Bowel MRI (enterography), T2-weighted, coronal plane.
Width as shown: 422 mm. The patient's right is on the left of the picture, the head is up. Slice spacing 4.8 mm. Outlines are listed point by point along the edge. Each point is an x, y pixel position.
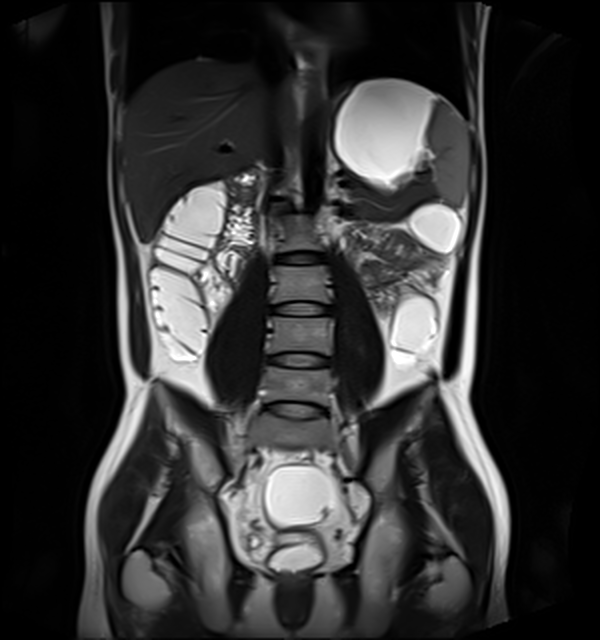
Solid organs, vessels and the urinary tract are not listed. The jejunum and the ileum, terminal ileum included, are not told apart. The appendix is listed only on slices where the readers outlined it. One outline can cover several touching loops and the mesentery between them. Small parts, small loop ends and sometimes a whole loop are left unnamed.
Seen on this image: the stomach on the left side, the duodenum on the right side, the jejunum/ileum on both sides, the ascending colon on the right side, the descending colon on the left side, the sigmoid colon and the rectum.
{"stomach": "outline 368,76 411,78 429,86 439,96 427,132 431,157 411,181 393,193 380,193 362,183 336,161 330,149 330,126 336,104 354,82", "duodenum": "outline 250,166 259,168 259,183 253,190 253,203 259,216 259,239 255,249 247,254 237,283 230,283 216,271 212,254 224,223 226,178", "jejunum/ileum": "outline 210,262 215,271 231,286 231,293 215,313 208,311 204,292 196,281 202,266; outline 356,222 401,228 413,236 427,261 435,262 443,270 437,289 430,293 404,281 397,286 391,315 382,315 364,289 358,271 360,260 342,247 342,232", "ascending colon": "outline 212,180 225,182 223,223 209,259 195,276 209,314 209,335 203,353 195,361 178,363 170,359 152,319 146,281 150,248 170,204 188,188", "descending colon": "outline 404,282 431,294 439,308 437,335 431,347 411,367 396,365 390,359 388,347 388,326 396,292; outline 428,202 443,202 453,208 461,218 461,233 457,245 445,261 432,259 420,247 416,236 408,227 410,214 418,206", "sigmoid colon": "outline 304,452 311,454 312,464 329,472 337,482 337,503 319,523 306,523 281,505 269,501 262,503 262,488 268,472 278,464 299,460", "rectum": "outline 264,502 281,506 302,522 311,524 327,550 327,559 321,567 301,575 278,575 266,567 266,556 276,543 276,534 264,517"}